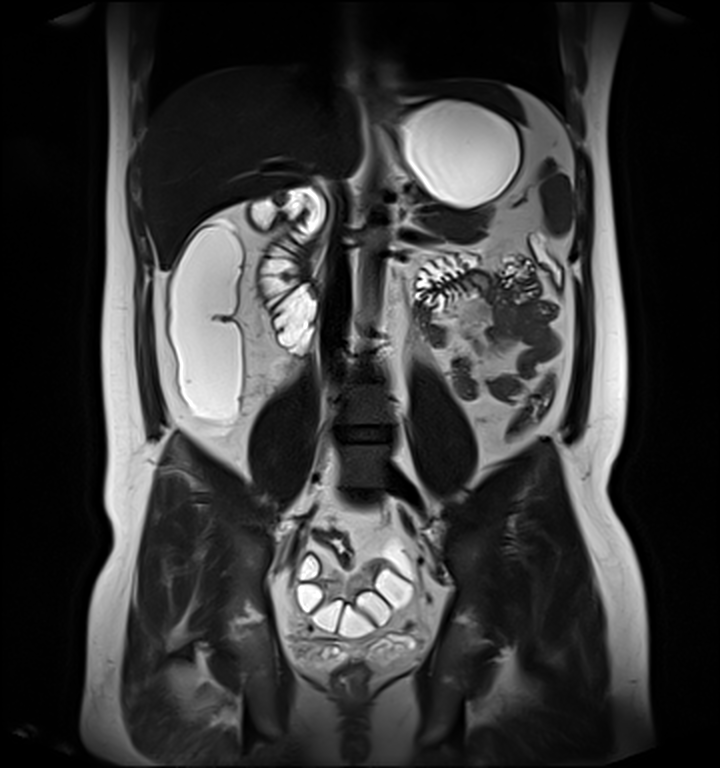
Coronal T2-weighted MRI of the abdomen and pelvis (MR enterography).
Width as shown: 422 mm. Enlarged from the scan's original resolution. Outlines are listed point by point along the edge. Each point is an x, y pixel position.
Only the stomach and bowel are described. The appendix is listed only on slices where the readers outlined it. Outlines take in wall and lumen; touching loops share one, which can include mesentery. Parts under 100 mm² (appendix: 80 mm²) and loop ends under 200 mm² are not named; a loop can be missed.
The stomach appears in 2 parts: outline 270,190 283,194 287,211 273,231 262,233 246,223 244,208 250,200; outline 440,96 481,102 517,124 523,136 523,165 501,197 473,209 454,209 430,197 402,167 394,137 396,118 414,104.
Duodenum: outline 296,182 315,182 329,200 329,217 315,240 309,270 321,304 319,323 311,349 301,357 288,353 274,341 268,312 256,291 258,260 268,242 284,229 282,220 288,211 284,194 276,188.
Small intestine, 3 separate parts: outline 392,536 399,538 409,552 415,583 407,605 383,629 359,639 342,639 314,629 305,615 296,613 292,599 294,574 304,556 317,556 321,579 325,582 335,578 343,582 347,592 350,582 380,559 384,540; outline 436,250 477,252 481,254 481,267 488,272 497,272 504,256 523,254 537,268 543,295 559,306 551,327 561,338 561,349 539,366 535,377 523,378 529,391 521,407 504,405 488,393 488,384 494,378 518,373 516,358 524,344 518,341 503,351 476,349 476,340 482,339 482,332 490,323 487,303 481,299 460,303 442,315 439,323 447,328 447,343 443,347 436,349 422,337 412,305 412,282 420,262; outline 462,354 471,358 471,375 479,384 479,395 473,401 466,401 456,393 450,377 452,358.
The ascending colon is seen at outline 212,216 229,218 245,248 235,314 243,332 245,385 241,413 223,435 208,431 182,401 176,385 176,358 166,337 166,282 170,270 192,230.
The descending colon appears in 2 parts: outline 544,374 555,376 555,401 549,411 536,421 522,406 528,401 530,394 538,389; outline 532,232 541,232 545,236 549,253 563,266 563,297 556,295 548,274 534,261 528,249 526,238.
The sigmoid colon lies in 2 separate regions: outline 314,528 337,528 349,536 355,552 351,569 344,569 334,552 312,537; outline 516,410 523,410 535,423 532,423 519,439 506,443 504,430.
The rectum lies at outline 354,660 371,666 371,679 365,688 361,707 346,703 330,681 330,670 334,666.